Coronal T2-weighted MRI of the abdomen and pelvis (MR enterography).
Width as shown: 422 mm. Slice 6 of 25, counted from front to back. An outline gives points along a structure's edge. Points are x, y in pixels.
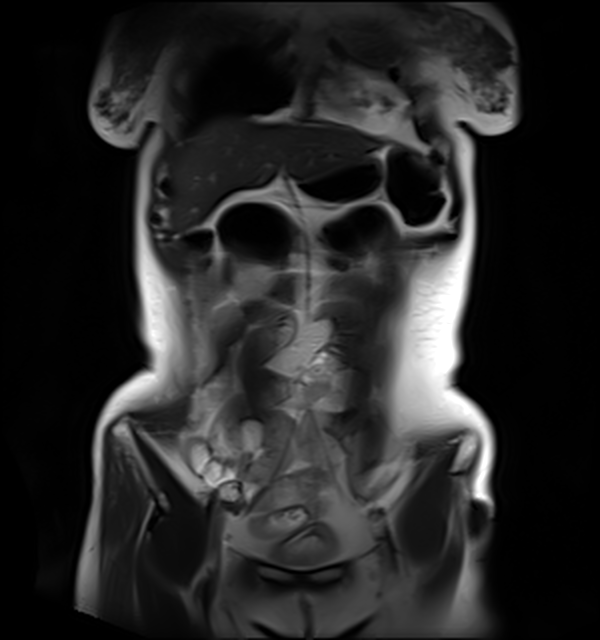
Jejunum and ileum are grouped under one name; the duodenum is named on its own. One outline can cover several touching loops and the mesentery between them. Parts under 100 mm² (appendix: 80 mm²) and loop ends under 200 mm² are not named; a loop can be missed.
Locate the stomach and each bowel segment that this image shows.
This slice shows the stomach, the small intestine on both sides of the midline and the transverse colon on both sides of the midline.
The stomach is seen at outline 364,156 377,158 383,174 379,187 369,195 349,201 324,201 306,191 330,170.
Small intestine, 3 separate parts: outline 248,300 263,300 295,320 295,333 263,362 266,368 291,380 289,397 269,410 285,414 293,422 289,438 293,444 293,463 285,473 300,468 323,468 327,472 327,487 317,496 315,513 307,529 294,529 279,537 254,537 250,533 250,520 271,514 271,509 254,507 247,513 230,513 220,503 216,492 192,473 186,463 192,440 207,440 208,424 214,414 232,396 238,395 236,360 244,336 226,345 222,341 222,330 234,311 234,304, minus the area inside outline 256,322 261,322 261,323 259,324 259,327 258,327 257,329 248,329 250,326 253,326, outline 246,418 263,428 261,432 261,451 263,453 261,455 244,453 241,456 241,465 238,465 236,460 231,457 225,459 218,457 216,455 218,430 221,428 221,437 232,450 239,450 242,447 242,430 and outline 296,496 302,502 305,502 305,507 301,503 296,503; outline 282,276 289,276 293,280 291,303 282,303 270,297 270,292 278,285; outline 348,270 365,270 377,286 377,297 369,307 364,307 361,303 355,304 363,312 361,341 345,365 336,367 323,377 316,375 309,383 304,383 302,374 306,364 322,347 322,342 330,333 330,320 322,321 320,310 330,302 338,300 356,303 353,295 326,295 328,284.
The transverse colon lies in 3 separate regions: outline 250,200 279,204 299,228 299,243 281,265 272,265 261,259 240,259 233,251 224,249 217,237 207,253 194,253 182,243 182,234 190,230 209,228 215,232 216,222 226,208; outline 370,202 383,204 399,226 399,239 393,245 368,245 357,255 346,255 316,239 316,232 326,222 339,218 358,204; outline 396,144 417,150 439,176 439,189 445,201 431,223 406,225 400,212 386,197 388,152.